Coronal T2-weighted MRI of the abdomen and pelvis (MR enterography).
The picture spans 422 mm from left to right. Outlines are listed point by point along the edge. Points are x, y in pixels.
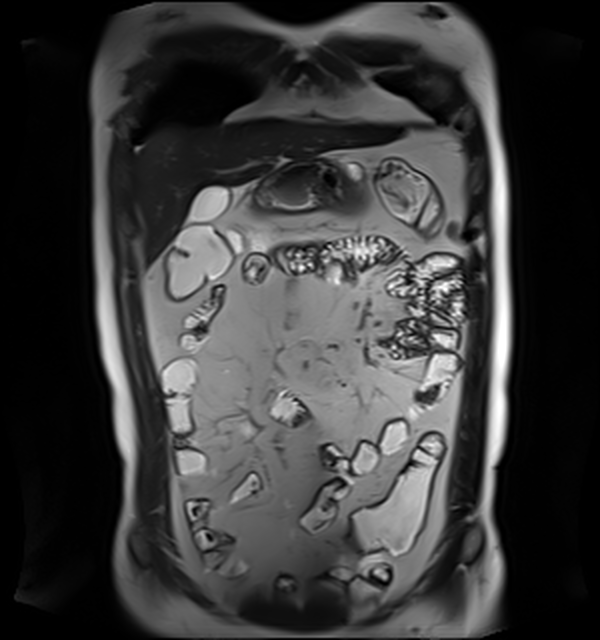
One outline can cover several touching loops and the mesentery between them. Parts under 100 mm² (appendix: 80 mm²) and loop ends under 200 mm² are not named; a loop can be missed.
This slice shows the stomach on both sides, the jejunum/ileum on both sides, the ascending colon on the right side, the transverse colon on both sides, the descending colon on the left side and the sigmoid colon on the left side.
Bowel segments:
- Stomach: outline 306,158 327,158 340,166 350,162 359,164 365,170 363,181 371,192 371,207 359,215 316,213 256,217 248,211 250,192 262,178 288,162
- Jejunum/ileum: outline 182,356 189,356 197,362 197,383 193,388 195,431 191,439 195,447 207,456 205,473 181,478 187,486 183,492 185,495 180,491 180,476 172,463 172,436 164,396 160,391 160,370 170,360; outline 214,284 227,284 227,297 221,309 215,312 201,347 195,351 186,351 178,343 178,338 184,331 182,320 208,299 208,290; outline 198,496 209,498 213,504 207,520 209,527 218,532 227,532 235,538 231,559 243,560 247,564 247,571 243,575 228,577 204,569 182,513 182,502 186,498; outline 252,470 259,474 263,482 261,491 239,505 230,505 228,494; outline 352,234 387,236 407,252 410,260 419,260 430,252 453,252 463,260 467,319 461,326 461,369 441,401 419,419 409,422 411,435 405,447 382,457 371,473 355,480 349,495 339,502 337,517 327,529 306,533 298,525 298,518 312,503 316,490 334,475 322,467 318,446 333,442 349,454 358,440 365,438 375,442 388,420 407,416 412,394 424,379 426,358 392,359 376,343 394,331 396,320 406,317 406,300 392,297 384,289 386,268 383,265 372,265 358,273 355,283 332,285 313,273 292,275 270,263 265,279 259,285 250,285 242,281 240,262 252,252 261,252 263,256 284,242 329,242; outline 282,388 295,394 311,410 313,419 309,423 288,427 268,415 272,394; outline 378,552 383,552 393,566 393,581 379,599 365,605 354,605 343,591 316,583 316,578 340,556 345,558 348,566 353,566 360,556
- Ascending colon: outline 172,246 179,246 197,258 207,276 207,283 185,301 170,301 164,295 160,256
- Transverse colon: outline 190,222 209,222 220,232 237,230 245,238 247,245 243,253 215,281 208,281 206,268 197,257 179,245 170,247 176,234; outline 388,156 405,160 414,170 429,178 429,185 413,217 405,223 386,211 372,187 376,166
- Descending colon: outline 430,180 441,194 445,221 441,231 431,241 424,241 406,222 414,217; outline 430,430 439,430 447,442 447,453 443,459 410,459 410,450
- Sigmoid colon: outline 408,458 441,462 433,480 425,529 413,549 405,555 392,557 383,551 358,555 346,541 348,514 360,506 379,502